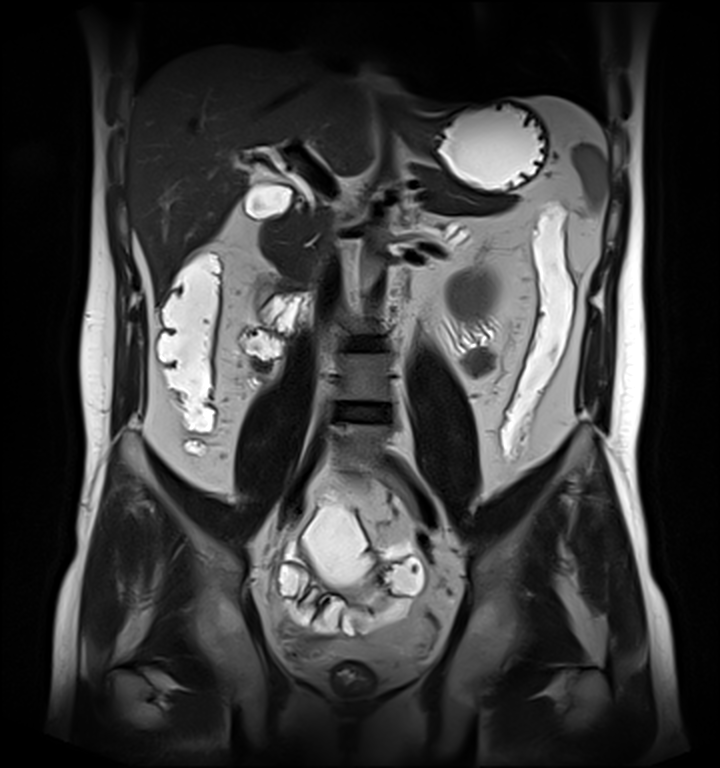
MR enterography, coronal T2-weighted HASTE.
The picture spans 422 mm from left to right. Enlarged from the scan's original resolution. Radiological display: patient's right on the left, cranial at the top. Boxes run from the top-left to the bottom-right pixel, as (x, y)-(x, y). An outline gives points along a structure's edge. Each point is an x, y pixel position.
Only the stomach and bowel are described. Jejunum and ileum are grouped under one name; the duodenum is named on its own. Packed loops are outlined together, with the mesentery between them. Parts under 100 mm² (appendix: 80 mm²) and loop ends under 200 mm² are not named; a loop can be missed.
The slice passes through the stomach to the left of the midline, the duodenum to the right of the midline, the small intestine on both sides of the midline, the ascending colon to the right of the midline, the transverse colon to the right of the midline, the descending colon to the left of the midline, the sigmoid colon and the rectum.
{"stomach": "box (434, 100)-(549, 193)", "duodenum": "box (242, 180)-(297, 221); box (256, 282)-(313, 339)", "small intestine": "outline (260, 322) (285, 340) (285, 351) (273, 369) (263, 376) (263, 381) (252, 387) (248, 383) (252, 366) (238, 347) (238, 334) (242, 328) (259, 326); outline (288, 542) (297, 544) (299, 557) (318, 584) (360, 610) (371, 612) (388, 599) (382, 585) (382, 550) (392, 544) (411, 544) (413, 553) (425, 566) (427, 583) (399, 621) (378, 625) (355, 637) (316, 635) (288, 619) (276, 589) (276, 568); box (426, 222)-(471, 249); box (442, 318)-(497, 377)", "ascending colon": "box (154, 260)-(223, 457)", "transverse colon": "box (188, 250)-(221, 263)", "descending colon": "outline (552, 200) (561, 202) (569, 214) (567, 259) (577, 284) (575, 321) (565, 357) (535, 412) (529, 443) (515, 459) (506, 459) (498, 443) (498, 426) (522, 367) (536, 315) (530, 236) (536, 216)", "sigmoid colon": "outline (326, 490) (335, 490) (348, 506) (357, 508) (379, 556) (379, 565) (348, 575) (339, 582) (337, 591) (314, 577) (298, 549) (298, 534)", "rectum": "box (328, 660)-(377, 699); outline (376, 566) (383, 590) (381, 601) (373, 605) (356, 605) (338, 591) (340, 582) (348, 576)"}